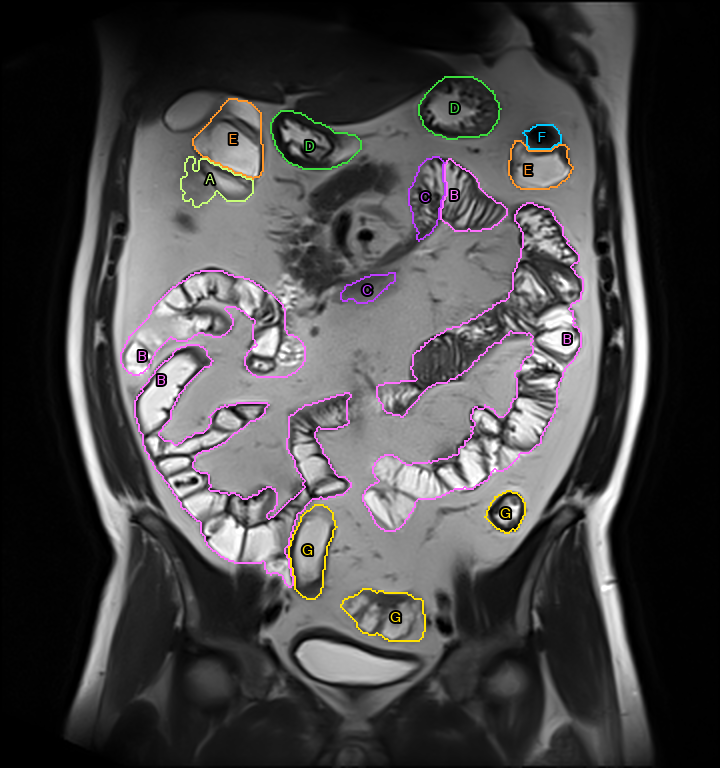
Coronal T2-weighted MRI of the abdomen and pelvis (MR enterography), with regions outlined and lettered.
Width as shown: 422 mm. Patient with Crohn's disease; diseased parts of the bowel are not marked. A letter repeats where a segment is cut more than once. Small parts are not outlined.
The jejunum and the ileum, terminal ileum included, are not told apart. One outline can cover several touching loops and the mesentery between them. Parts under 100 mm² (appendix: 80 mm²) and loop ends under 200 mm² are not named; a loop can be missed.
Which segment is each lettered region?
A: ascending colon
B: small bowel
C: duodenum
D: stomach
E: transverse colon
F: descending colon
G: sigmoid colon